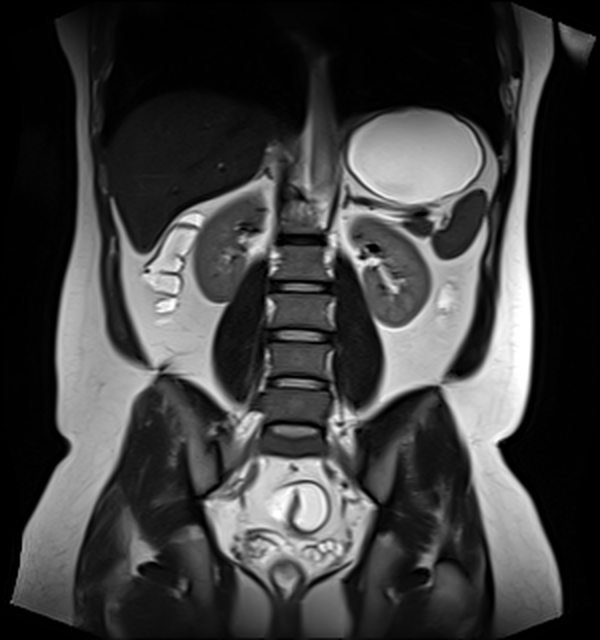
Magnetic resonance enterography at 3 T, coronal T2 HASTE.
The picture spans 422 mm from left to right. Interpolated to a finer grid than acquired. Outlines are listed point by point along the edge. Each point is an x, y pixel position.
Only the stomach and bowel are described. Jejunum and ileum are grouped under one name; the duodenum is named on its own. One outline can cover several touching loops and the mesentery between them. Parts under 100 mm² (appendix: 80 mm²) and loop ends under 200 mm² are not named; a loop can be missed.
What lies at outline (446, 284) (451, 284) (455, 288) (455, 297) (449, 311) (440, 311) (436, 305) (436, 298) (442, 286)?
Descending colon.
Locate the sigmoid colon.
Outline (298, 480) (313, 480) (321, 484) (329, 495) (323, 487) (314, 485) (311, 491) (295, 496) (291, 508) (291, 525) (285, 519) (274, 519) (268, 511) (270, 496) (280, 486).
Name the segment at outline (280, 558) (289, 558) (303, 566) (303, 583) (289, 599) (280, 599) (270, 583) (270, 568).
Rectum.
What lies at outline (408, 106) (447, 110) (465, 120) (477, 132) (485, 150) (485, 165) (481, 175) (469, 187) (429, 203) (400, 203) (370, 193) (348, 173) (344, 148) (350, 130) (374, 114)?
Stomach.
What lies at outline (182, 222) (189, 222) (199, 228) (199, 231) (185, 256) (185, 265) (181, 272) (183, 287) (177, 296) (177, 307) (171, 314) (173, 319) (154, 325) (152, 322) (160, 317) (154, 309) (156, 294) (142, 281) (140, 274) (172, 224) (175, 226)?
Ascending colon.
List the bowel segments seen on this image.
Seen on this image: the stomach on the patient's left, the ascending colon on the patient's right, the transverse colon on the patient's right, the descending colon on the patient's left, the sigmoid colon and the rectum.